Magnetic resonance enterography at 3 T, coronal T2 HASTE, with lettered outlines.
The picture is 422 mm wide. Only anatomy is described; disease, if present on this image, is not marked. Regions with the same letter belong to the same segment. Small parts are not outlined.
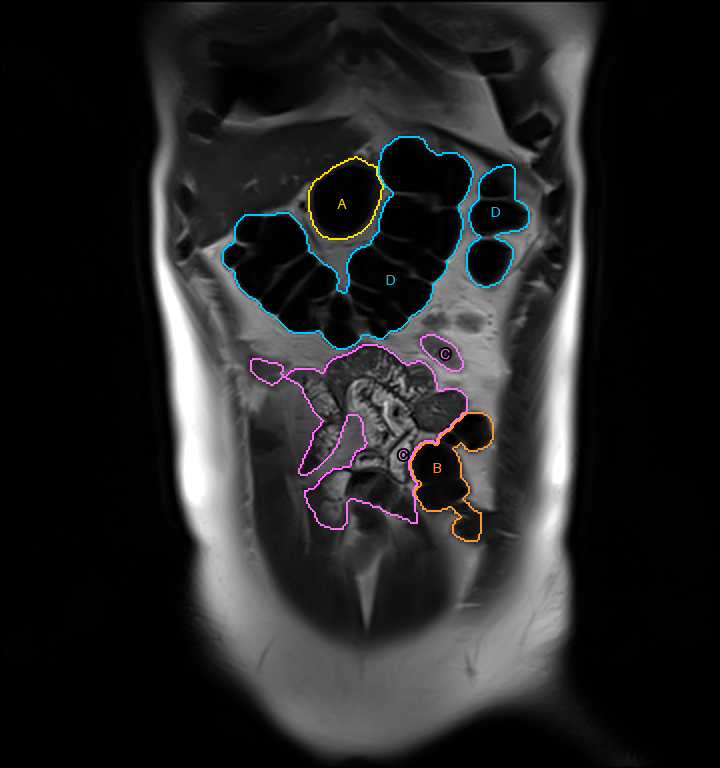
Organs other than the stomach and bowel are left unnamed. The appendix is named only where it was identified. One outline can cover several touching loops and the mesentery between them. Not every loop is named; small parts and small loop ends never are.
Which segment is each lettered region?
A: stomach
B: sigmoid colon
C: small intestine (jejunum and ileum)
D: transverse colon